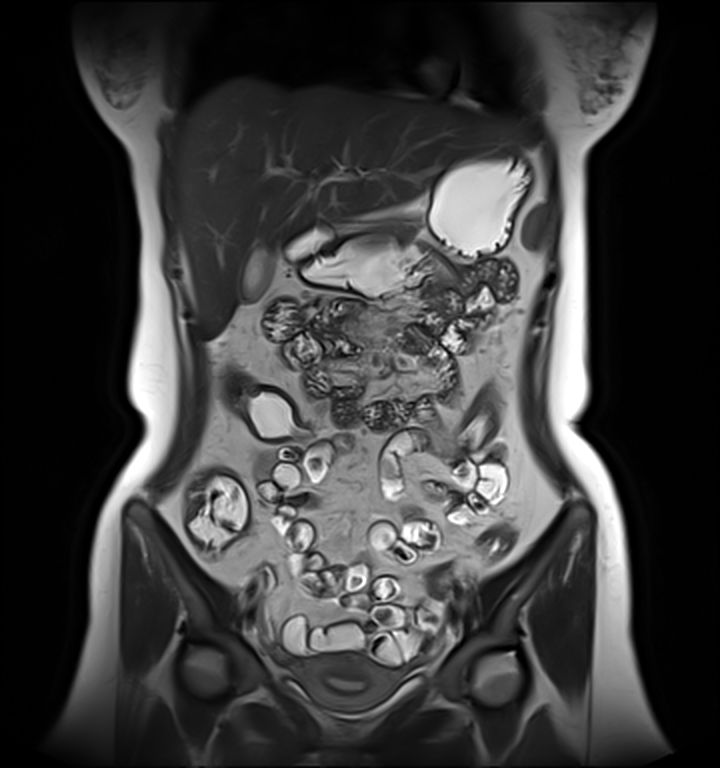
Bowel MRI (enterography), T2-weighted, coronal plane.
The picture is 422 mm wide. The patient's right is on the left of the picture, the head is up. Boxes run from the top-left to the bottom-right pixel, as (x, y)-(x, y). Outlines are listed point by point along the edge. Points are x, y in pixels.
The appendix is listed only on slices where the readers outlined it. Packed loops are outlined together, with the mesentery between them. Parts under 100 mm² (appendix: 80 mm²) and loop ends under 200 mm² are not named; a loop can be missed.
The stomach lies in 2 separate regions: box (296, 232)-(431, 301); box (426, 146)-(533, 259).
The duodenum lies at outline (320, 220) (335, 228) (335, 239) (321, 253) (312, 253) (297, 263) (286, 263) (282, 259) (284, 240).
The small intestine (jejunum and ileum) appears in 4 parts: outline (334, 432) (351, 434) (351, 449) (329, 464) (329, 473) (321, 481) (312, 485) (304, 477) (291, 492) (309, 492) (309, 499) (297, 508) (295, 515) (317, 528) (311, 549) (321, 552) (330, 562) (349, 564) (358, 558) (369, 558) (376, 572) (395, 574) (399, 580) (399, 593) (393, 600) (396, 604) (417, 606) (424, 598) (435, 598) (447, 606) (443, 629) (435, 637) (428, 635) (419, 655) (397, 669) (382, 667) (353, 651) (296, 657) (278, 643) (280, 624) (294, 614) (305, 614) (312, 626) (325, 626) (342, 618) (368, 619) (367, 615) (344, 609) (337, 601) (306, 597) (300, 591) (302, 580) (286, 569) (286, 538) (270, 521) (272, 508) (256, 493) (256, 484) (270, 477) (270, 468) (276, 465) (274, 454) (284, 444) (307, 448); outline (432, 248) (456, 266) (466, 268) (482, 260) (507, 258) (521, 274) (521, 287) (513, 299) (500, 301) (483, 323) (463, 334) (471, 344) (467, 355) (455, 358) (463, 395) (455, 407) (433, 398) (439, 431) (429, 447) (403, 460) (407, 491) (399, 501) (388, 503) (376, 487) (376, 456) (394, 428) (376, 433) (368, 431) (361, 421) (351, 429) (336, 427) (328, 402) (308, 399) (302, 393) (302, 372) (288, 369) (278, 361) (276, 350) (280, 344) (266, 341) (258, 322) (270, 300) (280, 294) (289, 294) (302, 304) (316, 296) (361, 300) (367, 307) (351, 319) (342, 319) (341, 331) (361, 346) (363, 353) (355, 359) (324, 357) (319, 362) (329, 372) (333, 385) (359, 384) (363, 395) (358, 410) (376, 400) (399, 398) (413, 402) (424, 392) (437, 392) (440, 380) (425, 365) (411, 377) (390, 367) (392, 356) (406, 343) (406, 324) (417, 322) (416, 316) (424, 309) (420, 294) (432, 279) (428, 265); box (366, 506)-(441, 565); box (422, 442)-(509, 527).
The appendix occupies box (258, 560)-(275, 643).
The cecum occupies box (182, 520)-(249, 561).
The ascending colon is seen at box (180, 466)-(251, 525).
The transverse colon lies in 2 separate regions: outline (226, 366) (249, 374) (260, 384) (283, 388) (315, 435) (283, 445) (266, 445) (254, 437) (244, 420) (226, 409) (226, 400) (220, 395) (220, 374); box (452, 384)-(501, 453).
The sigmoid colon appears in 2 parts: box (422, 558)-(455, 599); box (476, 522)-(521, 565).